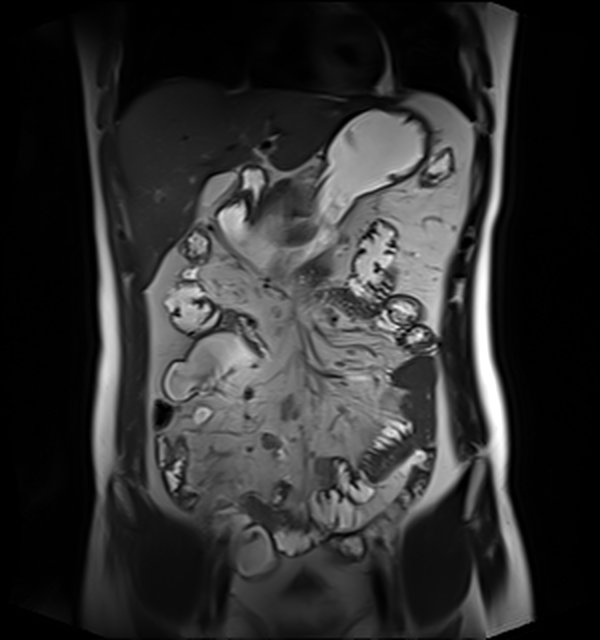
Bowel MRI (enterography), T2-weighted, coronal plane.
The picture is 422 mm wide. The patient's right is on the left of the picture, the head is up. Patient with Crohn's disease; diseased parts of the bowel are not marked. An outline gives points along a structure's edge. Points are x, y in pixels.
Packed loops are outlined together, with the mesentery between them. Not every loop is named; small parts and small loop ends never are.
The slice passes through the stomach on both sides of the midline, the duodenum to the right of the midline, the small intestine on both sides of the midline, the cecum to the right of the midline, the ascending colon to the right of the midline, the transverse colon on both sides of the midline and the sigmoid colon.
Stomach: outline (372, 106) (409, 108) (427, 120) (431, 128) (431, 143) (429, 153) (417, 171) (391, 187) (362, 197) (343, 223) (335, 222) (341, 232) (339, 245) (308, 259) (291, 273) (284, 273) (279, 267) (260, 273) (236, 255) (224, 243) (214, 221) (214, 212) (238, 186) (254, 200) (259, 200) (255, 210) (257, 227) (275, 242) (276, 248) (305, 244) (318, 233) (314, 223) (314, 188) (322, 167) (324, 148) (352, 114).
Duodenum: outline (248, 164) (263, 166) (269, 174) (269, 185) (259, 199) (254, 199) (238, 185) (238, 172).
The small intestine lies in 6 separate regions: outline (176, 436) (185, 438) (189, 450) (185, 487) (199, 494) (195, 509) (189, 513) (180, 509) (168, 497) (160, 477) (160, 468) (172, 453) (170, 438) (173, 440); outline (218, 330) (243, 332) (255, 346) (251, 363) (218, 375) (209, 397) (194, 397) (185, 403) (170, 401) (162, 391) (162, 374) (166, 366) (176, 360) (185, 360) (194, 342); outline (200, 400) (207, 402) (215, 410) (215, 415) (203, 427) (194, 427) (190, 421) (190, 412); outline (392, 270) (395, 272) (393, 291) (415, 296) (423, 304) (423, 323) (433, 330) (441, 346) (435, 358) (435, 433) (423, 446) (421, 459) (402, 463) (377, 484) (375, 495) (363, 506) (369, 519) (354, 527) (351, 533) (326, 535) (321, 545) (303, 555) (280, 555) (277, 565) (269, 573) (249, 579) (242, 577) (228, 557) (226, 542) (212, 537) (208, 531) (208, 518) (214, 506) (220, 500) (235, 502) (244, 492) (255, 492) (262, 500) (269, 500) (274, 486) (280, 480) (287, 480) (291, 491) (281, 509) (299, 514) (304, 511) (306, 498) (326, 485) (326, 480) (314, 471) (316, 458) (343, 456) (355, 466) (380, 426) (388, 418) (400, 415) (400, 398) (404, 390) (390, 385) (384, 372) (386, 368) (397, 368) (408, 359) (408, 354) (379, 331) (370, 329) (367, 321) (350, 321) (342, 315) (334, 325) (314, 297) (316, 290) (345, 286) (354, 296) (373, 306) (390, 293); outline (264, 432) (269, 432) (279, 438) (285, 450) (283, 459) (278, 459) (271, 449) (266, 449) (262, 445); outline (312, 260) (323, 262) (329, 273) (319, 285) (319, 279) (312, 279) (309, 285) (300, 285) (296, 274) (304, 264).
The cecum is seen at outline (158, 434) (165, 436) (165, 445) (167, 446) (165, 459) (156, 457) (156, 436).
The ascending colon is seen at outline (156, 400) (161, 400) (173, 408) (171, 419) (165, 424) (165, 429) (161, 433) (154, 429) (154, 402).
The transverse colon appears in 3 parts: outline (196, 226) (203, 226) (211, 238) (211, 253) (199, 274) (207, 295) (220, 308) (245, 312) (255, 318) (257, 335) (265, 342) (267, 353) (254, 345) (243, 331) (233, 329) (216, 327) (207, 335) (188, 339) (166, 315) (162, 307) (164, 298) (182, 281) (180, 274) (188, 267) (188, 260) (178, 251) (178, 246); outline (384, 216) (397, 220) (397, 253) (385, 270) (391, 276) (389, 293) (370, 305) (361, 295) (348, 289) (346, 278) (352, 275) (350, 264) (358, 249) (358, 240) (376, 218); outline (446, 146) (453, 150) (455, 171) (435, 187) (418, 187) (420, 172) (430, 158).
Sigmoid colon: outline (428, 444) (437, 448) (433, 475) (425, 493) (409, 506) (405, 519) (393, 529) (374, 535) (359, 559) (334, 559) (322, 547) (322, 540) (332, 534) (353, 534) (354, 528) (367, 522) (392, 500) (397, 500) (404, 491) (410, 468) (422, 459) (422, 452).